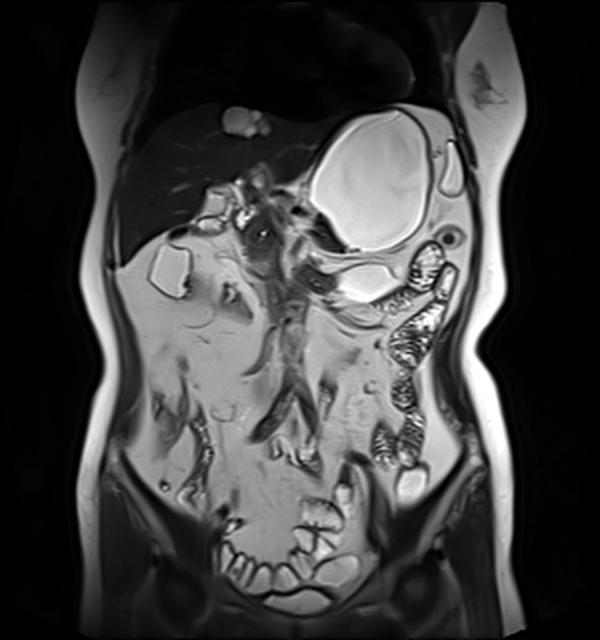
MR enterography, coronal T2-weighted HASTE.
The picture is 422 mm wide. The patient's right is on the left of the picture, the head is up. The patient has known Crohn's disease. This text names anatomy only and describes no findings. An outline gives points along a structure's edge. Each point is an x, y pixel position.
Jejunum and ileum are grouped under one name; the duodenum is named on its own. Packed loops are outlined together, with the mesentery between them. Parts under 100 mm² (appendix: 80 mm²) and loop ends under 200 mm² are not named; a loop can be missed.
The stomach lies at outline 388,108 407,110 425,128 433,154 433,191 423,227 413,237 385,251 352,253 340,243 330,222 308,203 306,182 324,146 346,122.
The duodenum appears in 2 parts: outline 246,204 253,204 257,208 257,215 245,229 238,231 230,220 238,208; outline 300,264 317,264 326,276 335,276 335,283 325,293 310,291 301,281 294,281 294,270.
The small bowel lies in 4 separate regions: outline 200,406 207,418 207,429 215,448 215,457 207,470 205,482 209,498 205,511 198,511 176,501 178,488 194,469 194,440 186,426 198,415; outline 434,238 443,246 445,257 457,266 459,275 431,347 413,370 417,405 425,420 421,457 409,467 382,469 376,465 373,471 364,469 359,472 353,484 351,509 341,532 341,543 333,557 315,568 313,579 291,591 248,593 220,571 220,544 229,540 238,552 245,552 258,562 283,562 290,548 294,547 292,528 302,521 302,502 306,498 332,499 334,484 342,466 348,463 348,454 361,452 370,457 370,434 378,420 385,420 394,434 406,425 402,410 392,403 390,397 390,388 396,376 402,373 402,368 390,357 388,340 406,318 428,301 428,296 416,297 407,309 393,315 380,313 372,304 406,283 412,254 422,242; outline 230,518 241,518 245,523 239,529 226,535 224,528; outline 322,376 327,376 337,384 337,393 329,406 329,413 321,420 317,430 315,445 323,462 323,469 319,477 314,477 299,467 290,465 285,457 272,459 268,455 268,440 276,434 301,440 314,431 314,420 320,407 318,382.
The appendix occupies outline 160,478 165,478 171,484 171,489 167,493 162,493 156,487 156,482.
The cecum lies at outline 180,378 187,386 187,425 175,443 164,451 160,447 156,418 150,413 150,396 157,392 163,398 167,411 175,418 176,404 180,401.
The transverse colon lies in 4 separate regions: outline 164,242 185,246 193,256 193,293 187,299 170,299 148,281 154,254; outline 230,198 237,200 237,211 227,220 227,227 223,231 219,233 196,233 194,231 196,220 204,216 221,214 226,209; outline 222,278 233,278 243,290 255,312 255,319 249,325 240,325 231,313 224,311 218,301 216,284; outline 360,262 383,262 392,268 399,266 405,270 405,283 373,303 356,303 338,289 336,276.
The descending colon appears in 2 parts: outline 444,224 459,224 463,228 463,241 459,245 444,247 434,237 434,232; outline 448,138 457,142 457,151 467,172 467,185 457,197 448,197 438,191 438,174 446,159 444,142.
The sigmoid colon appears in 2 parts: outline 346,552 359,556 361,560 361,569 355,581 339,587 314,581 314,572 322,562; outline 418,460 429,464 429,481 417,497 404,501 394,491 396,472 398,468 413,466.